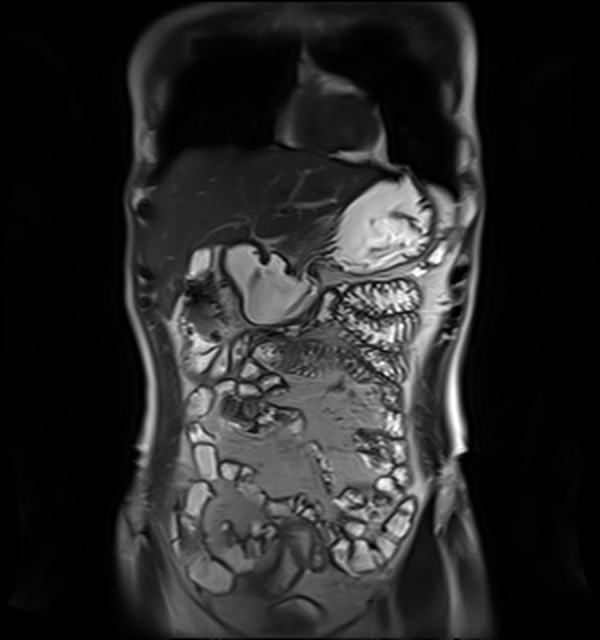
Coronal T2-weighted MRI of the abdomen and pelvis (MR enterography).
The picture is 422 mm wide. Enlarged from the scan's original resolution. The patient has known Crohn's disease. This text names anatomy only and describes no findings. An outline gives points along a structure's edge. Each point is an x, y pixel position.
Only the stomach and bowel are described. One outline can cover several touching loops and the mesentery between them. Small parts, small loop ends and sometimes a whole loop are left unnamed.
The slice passes through the stomach on both sides, the jejunum/ileum on both sides, the transverse colon on both sides and the sigmoid colon on the left side.
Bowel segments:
- Stomach: outline 400,174 409,174 427,190 435,204 437,219 433,241 423,257 371,275 348,275 331,267 318,267 321,299 309,317 281,327 258,327 242,317 238,296 220,269 220,252 224,246 251,238 266,250 281,252 290,264 297,264 326,237 340,210 356,194 380,178
- Jejunum/ileum: outline 390,278 411,278 423,294 417,310 421,327 415,339 405,346 409,371 403,382 405,435 409,446 407,463 413,474 413,483 401,499 380,509 367,522 363,537 338,539 329,548 329,559 323,571 319,575 313,571 302,573 281,597 264,597 261,593 252,595 235,589 225,595 200,591 176,561 166,529 180,492 190,480 198,477 186,437 184,402 188,394 200,384 235,378 240,373 242,360 266,340 278,336 299,338 312,326 329,322 332,310 348,291 348,282, minus the area inside outline 324,362 335,364 356,384 373,384 383,406 381,427 358,427 353,432 355,453 361,463 381,473 373,480 371,489 346,485 331,498 331,505 341,512 341,517 335,521 324,519 322,506 317,501 310,501 303,491 270,497 256,485 256,470 249,463 220,457 216,445 218,434 202,423 212,412 217,412 228,428 248,436 263,436 276,428 285,428 292,436 299,436 306,429 304,412 293,405 272,403 266,396 288,391 288,382 282,372 315,378, outline 216,480 229,482 238,494 259,504 267,521 252,519 245,531 240,533 231,519 220,519 211,531 206,531 204,514 208,504 218,495 214,487, outline 298,528 303,528 304,530 309,530 311,532 309,547 307,548 307,559 305,561 302,559 304,557 304,546 293,535 282,533 282,530 297,530 and outline 276,542 279,544 279,551 277,552 275,563 271,567 254,575 254,572 258,567 258,562 266,555 268,548 273,546; outline 312,440 321,446 331,466 329,489 324,487 320,479 320,470 314,458 304,449 304,444
- Transverse colon: outline 208,270 223,282 221,301 227,318 225,339 228,342 244,330 289,328 290,324 309,318 322,301 320,292 326,286 347,282 347,291 331,310 329,321 312,325 299,337 278,335 266,339 241,360 235,377 202,383 188,379 182,369 180,352 184,338 178,329 178,316 182,311 186,280 197,280; outline 440,238 445,238 449,242 449,247 443,261 437,267 419,277 414,277 409,273 402,275 402,270 411,270 412,266 421,260
- Sigmoid colon: outline 406,496 417,498 413,525 399,544 397,553 381,569 371,573 348,575 328,561 330,548 338,540 371,540 380,531 382,522 394,511 396,504